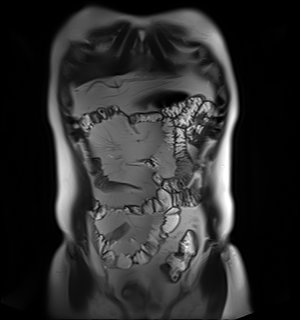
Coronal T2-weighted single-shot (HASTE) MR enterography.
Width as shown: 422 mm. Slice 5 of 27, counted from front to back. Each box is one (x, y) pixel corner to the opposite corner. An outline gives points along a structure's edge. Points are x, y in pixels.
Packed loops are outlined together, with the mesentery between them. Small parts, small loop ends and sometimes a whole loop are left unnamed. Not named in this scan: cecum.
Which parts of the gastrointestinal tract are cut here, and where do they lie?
This slice shows the small intestine (jejunum and ileum) on both sides of the midline, the transverse colon and the sigmoid colon on the patient's left.
The small intestine (jejunum and ileum) lies in 4 separate regions: outline 111,104 118,108 118,112 114,115 108,116 105,120 102,119 97,123 94,123 88,133 84,135 79,128 79,119 82,115 84,113 89,114 99,107 108,107; outline 197,94 203,95 207,100 211,101 214,106 214,114 210,122 206,126 205,139 202,148 198,149 186,142 186,150 193,163 196,165 196,169 192,174 188,186 196,181 196,190 199,189 202,190 202,200 192,207 179,207 180,221 178,225 159,245 158,251 151,257 148,262 144,264 135,263 126,269 117,267 104,268 101,257 92,242 92,232 94,227 103,235 111,232 111,235 117,240 112,247 116,254 124,253 132,255 139,249 140,245 147,240 148,234 152,230 151,226 160,225 163,222 163,214 155,212 152,214 135,214 126,213 124,211 118,211 115,213 108,211 102,218 94,220 89,214 90,200 94,198 98,200 101,205 113,209 122,208 125,205 140,206 145,200 156,195 158,186 152,180 152,173 155,171 163,178 170,178 174,175 177,167 176,161 173,156 173,149 169,148 164,141 164,133 161,129 161,122 144,121 131,124 129,116 144,112 159,112 167,106 170,107 183,102 189,97; outline 92,157 100,158 103,174 107,176 111,181 128,184 135,187 123,186 120,188 108,191 103,191 96,187 94,184 95,177 91,173 90,159; box (136, 155) to (158, 169).
Transverse colon: outline 158,90 185,91 189,95 185,100 175,103 170,106 167,105 160,110 152,106 149,106 146,109 142,109 136,105 136,102 139,99.
The sigmoid colon occupies outline 193,225 198,227 197,229 194,230 199,237 197,253 191,260 189,267 181,274 180,278 176,282 170,282 161,271 160,265 166,262 167,257 171,253 178,250 178,243 180,239 186,230 195,229 192,227.